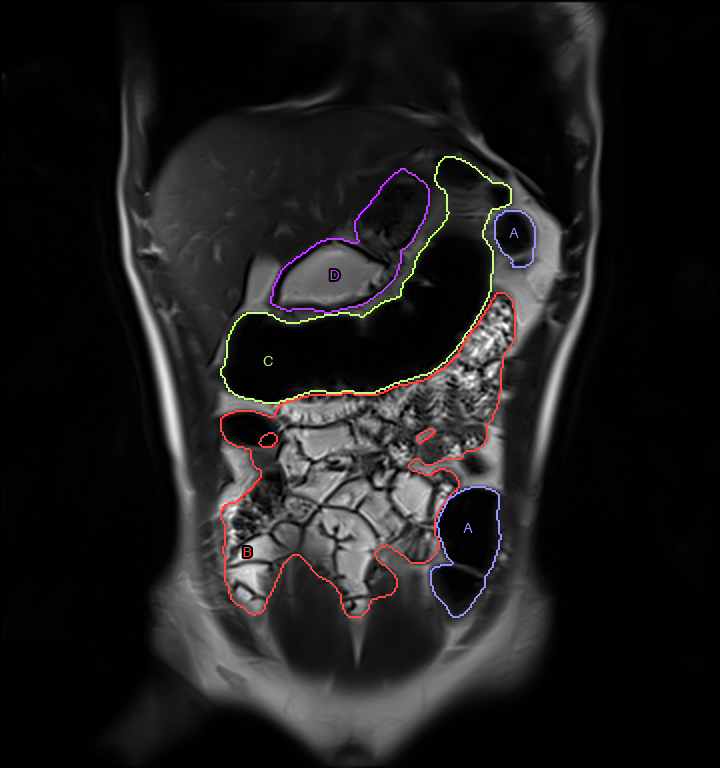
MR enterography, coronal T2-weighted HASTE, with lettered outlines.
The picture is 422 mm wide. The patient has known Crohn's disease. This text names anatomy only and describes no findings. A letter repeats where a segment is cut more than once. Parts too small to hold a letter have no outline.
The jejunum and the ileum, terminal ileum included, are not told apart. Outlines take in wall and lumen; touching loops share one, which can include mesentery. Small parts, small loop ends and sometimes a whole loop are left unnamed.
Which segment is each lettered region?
A: descending colon
B: jejunum/ileum
C: transverse colon
D: stomach